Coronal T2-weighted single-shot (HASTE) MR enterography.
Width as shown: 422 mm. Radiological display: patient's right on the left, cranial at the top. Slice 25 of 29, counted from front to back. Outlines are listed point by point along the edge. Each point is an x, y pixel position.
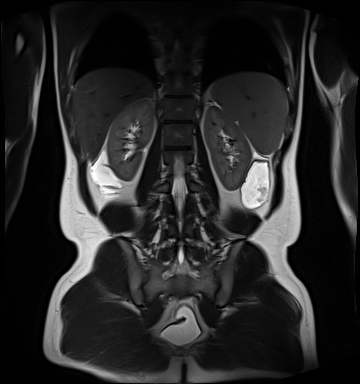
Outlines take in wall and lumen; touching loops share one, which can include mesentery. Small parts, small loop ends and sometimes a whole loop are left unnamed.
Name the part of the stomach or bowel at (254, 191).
Descending colon.
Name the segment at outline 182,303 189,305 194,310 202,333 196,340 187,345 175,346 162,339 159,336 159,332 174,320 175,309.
Rectum.
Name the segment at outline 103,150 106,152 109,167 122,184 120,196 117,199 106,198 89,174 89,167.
Ascending colon.
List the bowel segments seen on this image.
Seen on this image: the ascending colon to the right of the midline, the descending colon to the left of the midline and the rectum.